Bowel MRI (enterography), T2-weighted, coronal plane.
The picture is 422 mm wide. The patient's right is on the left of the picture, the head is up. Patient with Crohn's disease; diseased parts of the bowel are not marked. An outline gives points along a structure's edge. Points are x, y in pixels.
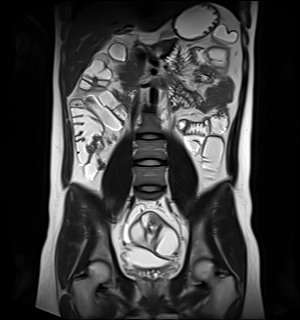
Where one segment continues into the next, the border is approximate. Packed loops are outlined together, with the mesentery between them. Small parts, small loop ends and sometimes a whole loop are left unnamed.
The stomach is seen at outline 199,3 207,3 214,6 219,13 219,22 208,34 199,39 182,39 173,30 173,19 184,9.
Duodenum, 3 separate parts: outline 114,42 120,42 127,48 127,57 123,62 112,59 107,52 109,45; outline 133,88 137,89 137,93 133,102 128,104 125,101 124,91; outline 176,44 178,47 178,52 175,61 176,67 173,70 172,73 179,79 179,81 177,81 174,84 174,94 170,99 168,99 164,90 167,85 166,71 164,68 164,59 166,56 172,52.
The small intestine appears in 4 parts: outline 94,134 97,134 102,138 102,144 104,147 98,154 98,156 101,160 99,159 97,161 99,170 92,179 89,179 84,175 82,167 87,163 91,157 92,143 94,142; outline 114,88 117,89 118,100 127,107 129,114 127,118 122,121 122,128 116,132 110,128 108,129 96,112 93,112 85,105 85,98 88,94 92,94 96,97 102,91; outline 138,204 142,204 144,206 144,209 136,215 131,221 127,231 130,241 125,244 123,242 122,230 129,214; outline 178,45 184,47 202,47 206,51 209,63 215,68 219,68 220,74 228,76 234,85 232,100 226,105 228,115 228,125 226,130 221,134 208,134 204,138 198,152 194,154 190,152 186,147 184,136 177,128 177,123 181,119 186,119 192,122 200,122 205,117 214,114 216,110 212,109 207,113 204,113 196,107 185,108 180,106 173,112 169,110 170,107 167,101 170,100 175,94 175,84 177,82 180,82 188,90 196,91 203,98 205,97 206,89 210,85 208,83 196,82 194,80 193,71 198,67 197,65 189,63 180,72 175,71 177,67 177,55 179,52.
Cecum: outline 83,137 84,140 89,138 93,141 91,143 90,157 86,163 82,166 79,164 77,159 75,141.
The ascending colon is seen at outline 92,59 99,59 111,71 110,83 101,91 95,91 92,89 85,94 81,94 78,98 82,100 84,105 93,114 98,116 104,125 104,132 101,137 99,134 94,133 92,136 93,140 89,137 84,139 83,136 75,140 69,102 70,98 76,93 75,89 78,86 82,71 90,63.
The transverse colon appears in 2 parts: outline 102,52 108,55 108,65 107,66 99,58 93,58 94,55; outline 221,23 224,24 229,31 236,31 237,39 235,42 230,44 227,48 209,47 214,44 211,37 211,32.
The descending colon lies in 2 separate regions: outline 209,135 219,135 224,142 221,162 216,172 202,171 202,145 205,138; outline 208,48 229,50 228,65 225,74 221,74 221,69 219,67 215,67 210,63 207,55.
Sigmoid colon, 2 separate parts: outline 146,211 155,212 176,231 179,238 179,248 170,256 160,256 154,251 154,247 151,244 152,234 148,233 146,235 146,241 144,238 131,240 129,235 131,224; outline 201,172 218,172 214,180 210,184 204,187 202,185 202,181 204,179.